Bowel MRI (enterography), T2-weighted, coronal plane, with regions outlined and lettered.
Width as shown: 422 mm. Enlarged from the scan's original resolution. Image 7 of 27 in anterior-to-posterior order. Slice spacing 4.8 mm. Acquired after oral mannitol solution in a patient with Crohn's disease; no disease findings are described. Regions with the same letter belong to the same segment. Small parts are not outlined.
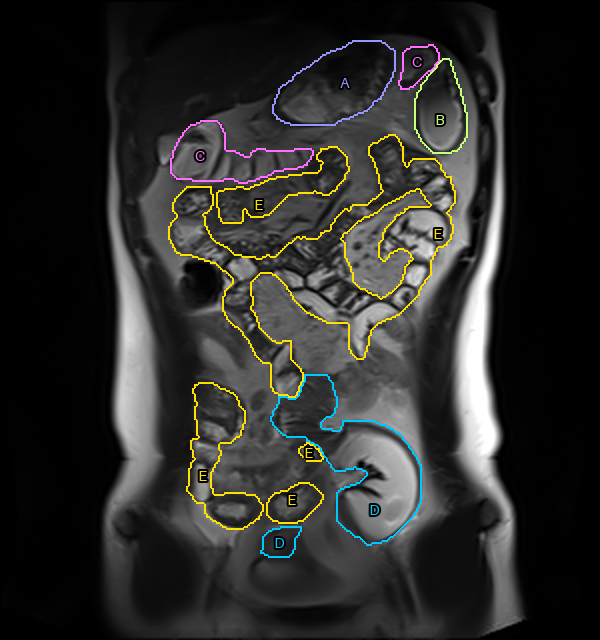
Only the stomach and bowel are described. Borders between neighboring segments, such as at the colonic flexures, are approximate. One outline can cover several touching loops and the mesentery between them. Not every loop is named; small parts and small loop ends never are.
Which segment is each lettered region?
A: stomach
B: descending colon
C: transverse colon
D: sigmoid colon
E: small intestine